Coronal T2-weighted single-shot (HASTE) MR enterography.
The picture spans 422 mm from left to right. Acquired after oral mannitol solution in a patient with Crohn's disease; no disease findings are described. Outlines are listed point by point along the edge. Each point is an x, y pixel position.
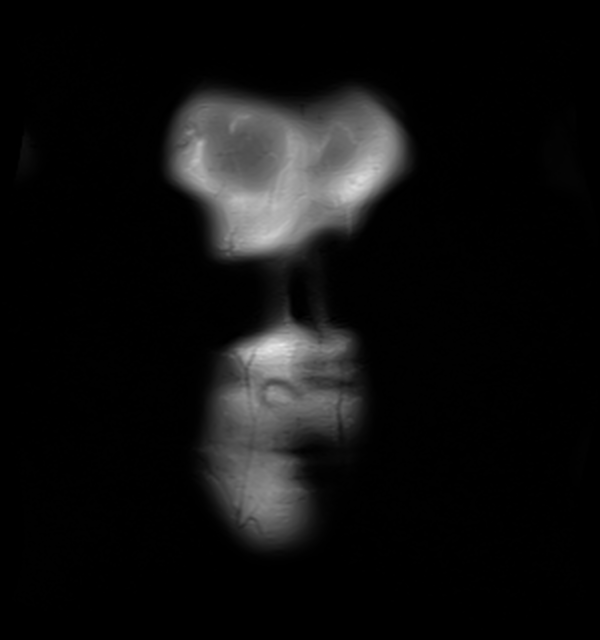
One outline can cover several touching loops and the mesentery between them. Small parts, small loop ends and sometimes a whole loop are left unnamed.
This image shows no part of the stomach, small intestine, colon or rectum.